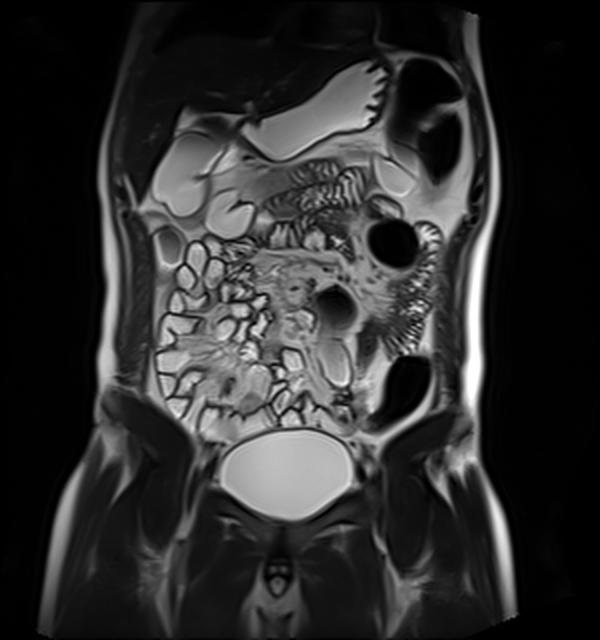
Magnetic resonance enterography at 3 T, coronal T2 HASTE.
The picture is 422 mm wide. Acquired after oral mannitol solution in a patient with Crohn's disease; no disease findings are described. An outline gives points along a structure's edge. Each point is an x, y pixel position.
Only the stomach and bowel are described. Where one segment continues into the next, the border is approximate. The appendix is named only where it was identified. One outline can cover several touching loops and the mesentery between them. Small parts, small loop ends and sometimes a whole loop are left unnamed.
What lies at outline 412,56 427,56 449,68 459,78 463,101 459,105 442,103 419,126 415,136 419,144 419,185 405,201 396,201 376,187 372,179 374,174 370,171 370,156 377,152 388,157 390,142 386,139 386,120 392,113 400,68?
Transverse colon.
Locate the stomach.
Outline 376,58 389,58 395,69 389,80 387,109 367,131 334,135 322,141 309,155 287,163 270,163 236,141 238,118 265,114 292,102 303,102 340,68.
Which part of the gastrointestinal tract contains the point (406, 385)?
Sigmoid colon.
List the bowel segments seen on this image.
Seen on this image: the stomach on both sides of the midline, the jejunum/ileum on both sides of the midline, the cecum on the patient's right, the ascending colon on the patient's right, the transverse colon on both sides of the midline, the descending colon on the patient's left and the sigmoid colon.